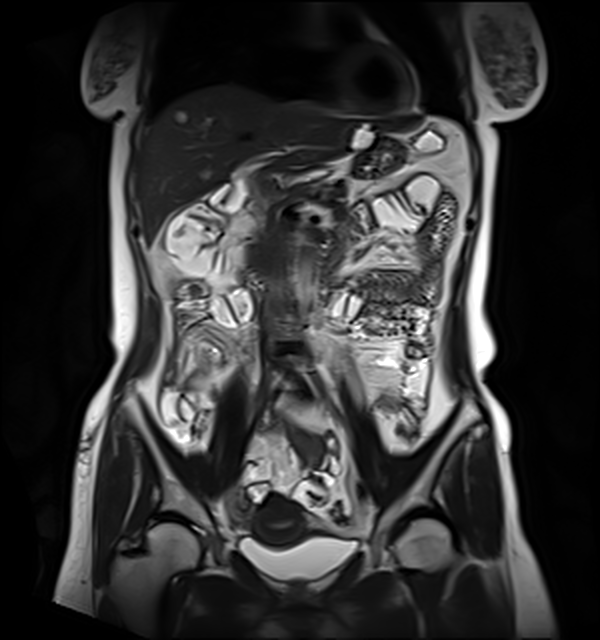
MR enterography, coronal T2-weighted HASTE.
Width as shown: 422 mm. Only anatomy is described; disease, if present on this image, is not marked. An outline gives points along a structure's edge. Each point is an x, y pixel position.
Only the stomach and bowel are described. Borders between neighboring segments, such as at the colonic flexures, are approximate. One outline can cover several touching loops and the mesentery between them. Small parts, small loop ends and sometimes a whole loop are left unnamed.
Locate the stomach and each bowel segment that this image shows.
The stomach lies in 2 separate regions: outline 312,164 327,164 333,168 333,173 305,185 282,189 275,197 265,199 256,197 248,183 248,178 264,166 289,166 297,170; outline 378,132 397,138 407,148 405,163 399,169 377,179 352,177 352,158 356,152 369,150 378,141.
Duodenum, 2 separate parts: outline 248,264 262,276 278,282 289,282 293,286 291,293 285,297 267,291 254,295 249,289 240,287 236,270 245,268; outline 356,198 365,198 369,202 377,216 375,231 369,237 360,239 351,253 343,250 337,269 329,274 329,295 322,299 316,293 318,274 314,265 320,240 330,232 335,236 340,231 338,222 350,213 348,206.
The small intestine (jejunum and ileum) appears in 5 parts: outline 204,338 217,338 221,342 219,345 225,354 225,365 214,365 213,371 199,388 199,401 195,405 198,410 209,408 209,413 205,431 197,441 192,441 190,426 180,417 178,400 182,395 182,386 194,371 196,344; outline 234,286 245,288 255,296 255,311 249,323 237,329 224,329 208,319 208,314 214,296 225,294; outline 260,458 267,460 273,468 269,478 273,491 263,503 242,509 242,468 248,460; outline 276,416 285,418 302,432 323,434 331,430 337,436 341,473 331,486 329,499 323,507 306,511 290,499 288,490 302,477 302,460 294,453 294,446 284,430 281,427 272,429; outline 444,190 451,192 457,200 457,217 451,243 443,258 441,299 431,322 433,385 429,407 423,419 416,419 409,407 400,409 397,415 384,417 372,411 372,402 380,394 397,398 402,393 404,370 376,365 374,360 390,347 390,342 387,339 364,341 348,337 346,324 334,319 330,308 340,292 346,289 344,282 348,276 357,276 368,268 403,268 414,272 420,269 420,258 410,244 414,241 414,232 434,211.
Cecum: outline 172,350 179,352 175,366 177,411 179,417 189,426 189,445 180,445 174,439 158,413 160,382 166,369 168,354.
Ascending colon: outline 190,278 201,278 207,284 205,299 209,313 203,319 194,319 185,328 174,349 174,290 182,280.
Transverse colon, 3 separate parts: outline 204,200 214,214 227,216 225,233 219,245 224,250 231,250 233,263 225,273 194,277 174,267 162,247 162,234 174,214; outline 414,172 429,172 443,184 433,211 413,233 396,233 389,229 376,231 378,216 366,198 371,200 380,192 397,188; outline 428,120 435,122 435,129 447,140 445,149 435,155 422,155 410,145 410,138 421,132.
The sigmoid colon lies in 2 separate regions: outline 336,500 343,500 346,506 353,508 351,525 340,527 330,519 328,510; outline 404,408 411,410 416,420 421,420 419,437 415,441 406,441 394,431 398,414.